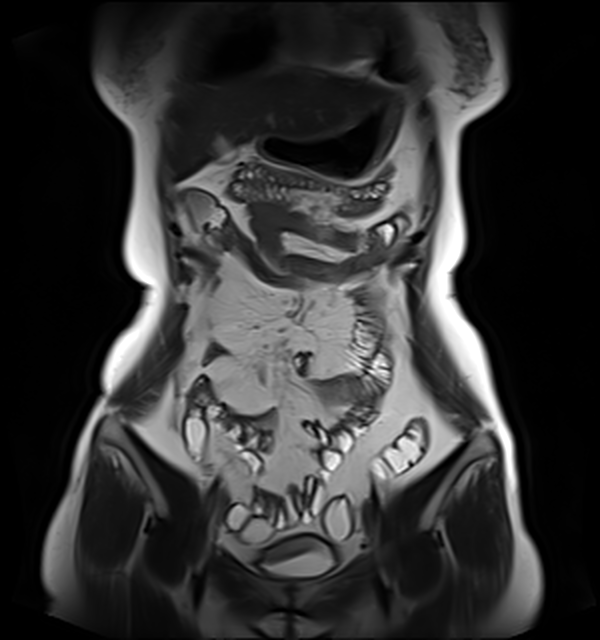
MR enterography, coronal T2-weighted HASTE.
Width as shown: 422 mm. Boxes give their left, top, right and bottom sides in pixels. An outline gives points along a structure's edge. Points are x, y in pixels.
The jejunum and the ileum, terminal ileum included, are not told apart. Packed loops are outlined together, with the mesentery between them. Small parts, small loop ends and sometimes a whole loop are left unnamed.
Seen on this image: the stomach, the jejunum/ileum on both sides of the midline, the transverse colon on both sides of the midline and the sigmoid colon to the left of the midline.
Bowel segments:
- Stomach: outline (398, 96) (405, 98) (405, 111) (401, 114) (397, 141) (383, 161) (357, 181) (324, 177) (309, 167) (278, 165) (266, 161) (256, 149) (258, 138) (264, 134) (299, 140) (345, 130)
- Jejunum/ileum: outline (202, 374) (211, 378) (217, 403) (225, 402) (237, 408) (240, 414) (263, 414) (277, 406) (277, 425) (271, 430) (271, 449) (260, 451) (255, 447) (251, 448) (263, 458) (261, 473) (254, 475) (252, 466) (240, 461) (240, 450) (231, 441) (220, 437) (211, 423) (205, 442) (207, 453) (203, 458) (209, 464) (211, 473) (206, 475) (202, 466) (190, 459) (184, 447) (182, 420) (188, 407) (186, 396) (192, 389) (192, 382); outline (210, 338) (223, 344) (231, 353) (214, 359) (204, 367) (200, 365) (200, 360); outline (388, 164) (395, 166) (395, 173) (387, 182) (389, 191) (381, 198) (379, 211) (359, 219) (340, 217) (337, 211) (330, 209) (332, 204) (341, 204) (346, 199) (343, 193) (293, 190) (295, 195) (289, 202) (290, 212) (311, 218) (314, 226) (355, 234) (355, 251) (342, 251) (333, 243) (310, 241) (291, 231) (284, 231) (279, 241) (288, 254) (307, 254) (332, 264) (341, 264) (348, 258) (365, 254) (378, 240) (385, 242) (387, 253) (375, 262) (379, 271) (369, 281) (379, 284) (387, 294) (387, 313) (383, 320) (385, 331) (379, 343) (395, 364) (391, 376) (393, 383) (385, 390) (381, 409) (375, 414) (377, 417) (371, 420) (363, 435) (353, 438) (351, 451) (341, 454) (337, 469) (331, 472) (329, 483) (323, 486) (323, 503) (313, 514) (313, 523) (306, 525) (300, 519) (289, 531) (274, 533) (267, 541) (248, 545) (224, 521) (224, 508) (232, 502) (251, 504) (254, 484) (287, 498) (288, 486) (299, 486) (300, 480) (308, 474) (315, 476) (322, 464) (310, 452) (322, 444) (302, 427) (302, 422) (319, 420) (321, 427) (327, 430) (339, 424) (356, 403) (328, 405) (313, 387) (304, 383) (308, 378) (327, 380) (352, 371) (344, 363) (344, 348) (354, 327) (354, 306) (335, 281) (308, 279) (290, 273) (264, 257) (256, 247) (258, 236) (248, 229) (252, 218) (246, 215) (244, 208) (250, 202) (228, 199) (224, 192) (238, 170) (252, 166) (273, 166) (282, 172) (357, 188) (373, 184); box left=294, top=350, right=313, bottom=375
- Transverse colon: outline (188, 186) (211, 192) (229, 210) (235, 223) (245, 230) (255, 244) (259, 259) (270, 270) (280, 276) (295, 276) (309, 283) (299, 287) (270, 285) (258, 279) (231, 251) (224, 249) (211, 233) (196, 233) (188, 221) (186, 208) (176, 201) (176, 194); outline (404, 206) (411, 210) (411, 225) (393, 245) (388, 247) (383, 239) (372, 241) (368, 230) (374, 224) (399, 212)
- Sigmoid colon: box left=320, top=492, right=353, bottom=543; outline (414, 416) (423, 416) (431, 426) (427, 453) (415, 467) (395, 481) (378, 481) (368, 471) (366, 462) (387, 446)